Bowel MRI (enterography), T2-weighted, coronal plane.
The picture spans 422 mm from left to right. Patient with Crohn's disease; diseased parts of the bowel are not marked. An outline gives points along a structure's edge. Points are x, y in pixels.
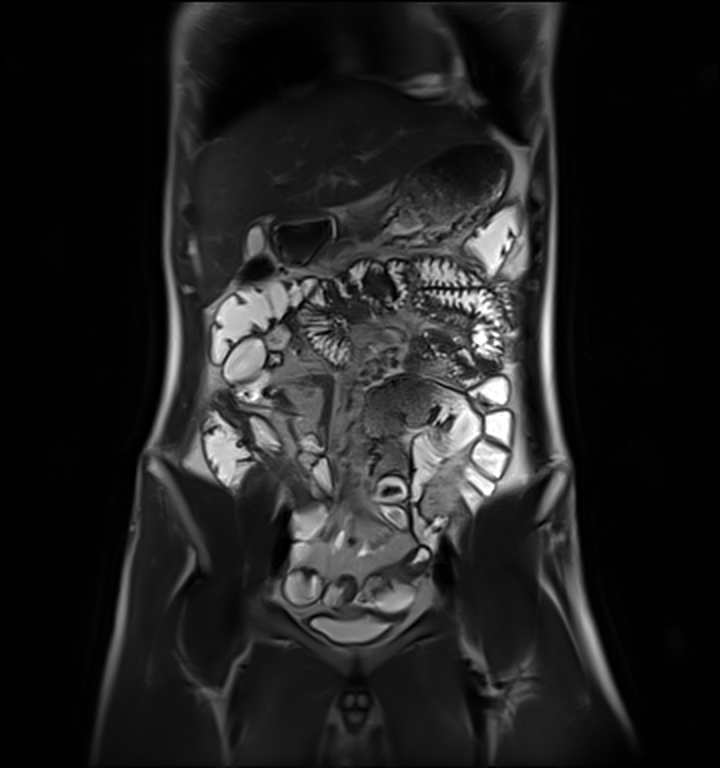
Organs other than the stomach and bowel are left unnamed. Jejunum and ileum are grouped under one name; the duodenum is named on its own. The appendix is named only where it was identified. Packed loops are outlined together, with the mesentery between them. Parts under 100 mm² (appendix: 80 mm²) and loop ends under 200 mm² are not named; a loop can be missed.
The slice passes through the stomach on both sides, the small bowel on both sides, the cecum on the right side, the ascending colon on the right side, the transverse colon on both sides, the descending colon on the left side and the sigmoid colon.
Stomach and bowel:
- Stomach: outline 290,212 327,212 339,220 343,237 333,249 303,267 286,265 270,249 268,232 274,220; outline 484,140 501,144 513,160 509,187 493,209 439,247 416,249 376,243 372,234 378,220 394,188 410,170 456,144
- Small bowel: outline 414,254 456,258 463,254 486,280 496,276 509,280 515,315 503,373 511,382 511,397 505,407 480,415 468,397 469,389 429,369 404,367 410,340 422,327 422,318 407,307 350,325 347,335 353,353 341,369 332,367 309,345 297,353 288,351 283,363 271,370 269,381 289,398 293,413 270,411 258,407 259,403 246,405 245,409 263,412 269,418 285,446 281,455 293,464 303,487 314,494 318,493 314,480 294,457 294,438 315,432 325,442 325,455 335,478 333,501 323,535 311,540 301,563 317,570 328,582 342,574 351,574 361,582 376,568 403,558 416,540 407,531 386,525 372,499 374,482 392,474 407,484 407,517 419,547 429,554 425,569 409,582 417,584 415,601 399,617 384,617 361,609 336,615 319,603 296,607 280,591 292,565 290,498 271,469 265,465 254,467 256,460 244,445 240,425 244,404 232,395 234,386 222,373 222,358 248,336 263,340 274,326 302,305 318,278 333,278 364,256 387,260
- Cecum: outline 202,420 214,426 226,420 239,422 243,430 243,447 255,460 253,469 244,473 239,483 224,485 212,479 200,447
- Ascending colon: outline 218,390 231,392 235,400 235,419 214,425 202,419 202,410; outline 260,252 265,252 273,260 277,273 236,289 242,268
- Transverse colon: outline 276,274 282,278 315,276 317,281 299,307 263,335 248,335 236,341 223,354 221,365 214,365 208,350 212,314 218,302 234,290; outline 508,200 519,204 521,233 497,275 486,279 480,268 464,257 462,242 498,204
- Descending colon: outline 504,408 513,412 511,457 470,457 470,448 478,441 482,428 486,427 484,416
- Sigmoid colon: outline 394,374 423,374 457,386 485,422 467,447 442,461 427,482 419,502 426,518 447,512 458,499 464,468 470,465 468,454 474,460 511,458 493,493 481,507 471,510 469,519 449,531 435,532 439,543 431,557 427,549 420,547 408,517 410,490 406,480 416,475 416,468 407,477 392,473 373,483 366,477 374,459 370,451 374,440 362,427 364,390 370,384 379,386, not counting the area inside outline 430,420 431,425 429,427 431,431 422,431 414,435 409,442 409,447 402,445 400,440 396,439 396,436 401,434 410,424 412,426 421,426